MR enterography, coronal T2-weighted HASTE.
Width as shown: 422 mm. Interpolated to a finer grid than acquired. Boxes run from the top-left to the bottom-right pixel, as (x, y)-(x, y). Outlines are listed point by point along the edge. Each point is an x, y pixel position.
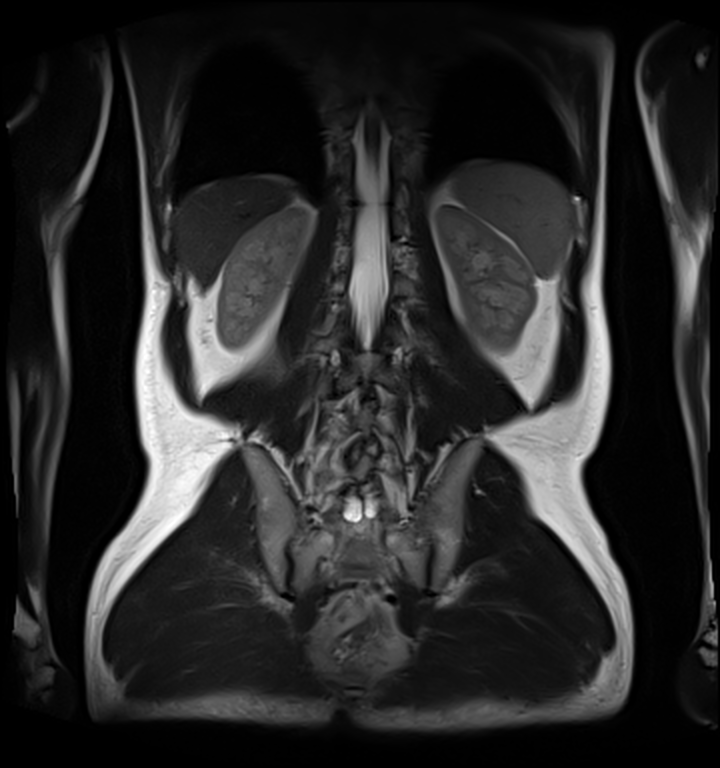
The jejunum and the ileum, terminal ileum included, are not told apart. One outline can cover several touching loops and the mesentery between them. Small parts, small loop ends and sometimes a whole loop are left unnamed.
This slice shows the rectum.
The rectum occupies outline (368, 620) (375, 622) (375, 631) (359, 642) (347, 663) (336, 661) (334, 648) (338, 638).